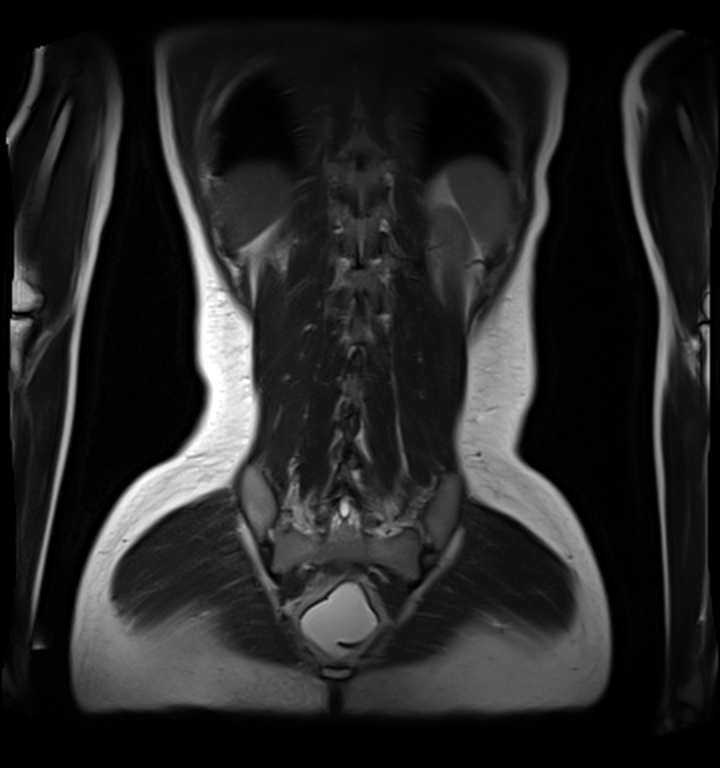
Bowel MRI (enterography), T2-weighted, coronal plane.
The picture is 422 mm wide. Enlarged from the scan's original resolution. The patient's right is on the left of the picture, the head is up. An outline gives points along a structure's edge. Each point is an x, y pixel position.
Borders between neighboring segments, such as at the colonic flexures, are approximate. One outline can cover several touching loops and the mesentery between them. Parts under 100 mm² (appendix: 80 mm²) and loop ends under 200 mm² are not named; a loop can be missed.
Seen on this image: the rectum.
The rectum occupies outline 342,578 363,584 373,611 379,616 379,627 371,639 360,643 345,659 332,661 300,633 298,614.